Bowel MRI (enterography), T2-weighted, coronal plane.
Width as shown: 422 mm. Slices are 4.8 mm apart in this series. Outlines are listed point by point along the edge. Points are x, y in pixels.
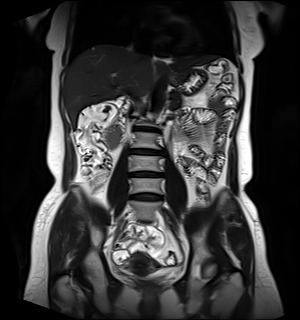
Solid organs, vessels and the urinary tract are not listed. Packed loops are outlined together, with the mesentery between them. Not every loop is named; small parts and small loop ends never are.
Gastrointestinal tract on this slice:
- Stomach: outline 193,66 199,66 203,69 207,75 207,80 197,93 194,95 185,95 176,86 175,77 180,71
- Duodenum: outline 126,97 129,100 129,106 126,113 127,124 124,138 120,140 121,132 118,128 114,127 113,125 114,120 117,117 120,108 123,105
- Small intestine: outline 130,222 144,226 154,226 162,231 164,243 158,250 159,254 155,258 149,259 149,255 145,251 137,250 124,260 121,264 117,264 113,261 111,257 113,242 121,233 126,224; outline 216,88 222,88 227,93 222,96 222,101 228,108 235,113 237,112 237,113 234,114 233,121 226,132 223,147 224,164 221,167 220,175 217,178 217,185 210,186 199,177 187,177 185,173 177,166 175,158 177,156 184,156 195,160 187,150 187,147 191,145 197,145 206,154 213,156 215,128 213,126 201,126 197,130 197,138 194,141 189,140 186,136 182,135 177,128 176,111 183,106 189,106 192,108 205,106 207,108 208,98
- Cecum: outline 106,153 109,153 113,157 112,167 106,177 104,184 96,191 94,191 88,177 80,172 80,166 98,155
- Ascending colon: outline 96,103 112,103 117,108 117,114 112,119 103,122 102,127 100,129 101,137 107,148 107,151 105,153 98,154 81,164 81,156 78,152 74,140 73,131 76,127 79,113 89,104
- Transverse colon: outline 219,59 224,59 228,62 228,70 225,73 215,75 204,68 206,64 216,64
- Descending colon: outline 197,178 201,179 201,182 209,190 208,201 199,202 195,199 195,182; outline 226,73 231,73 233,76 233,90 230,93 236,98 238,108 236,112 228,107 223,101 223,96 228,93 222,87 215,88 221,81 221,77
- Sigmoid colon: outline 170,250 175,253 178,259 176,265 174,266 167,266 164,262 164,259 167,256 168,251